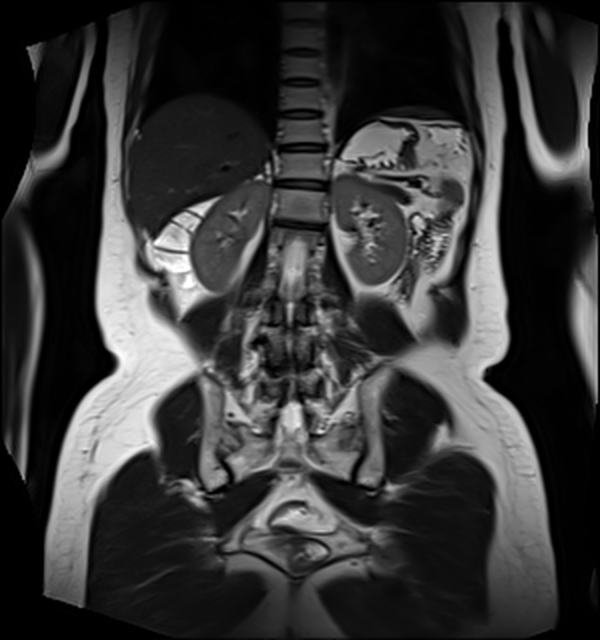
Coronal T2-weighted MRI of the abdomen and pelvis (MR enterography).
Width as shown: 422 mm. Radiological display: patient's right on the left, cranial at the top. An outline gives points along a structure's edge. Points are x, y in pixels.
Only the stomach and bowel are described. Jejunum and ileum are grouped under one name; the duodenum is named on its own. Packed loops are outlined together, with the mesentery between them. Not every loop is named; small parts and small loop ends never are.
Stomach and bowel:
- Stomach: outline (378, 118) (407, 122) (417, 130) (419, 139) (413, 148) (415, 165) (411, 169) (358, 169) (353, 163) (340, 159) (340, 150) (352, 132)
- Small intestine: outline (436, 214) (445, 214) (451, 218) (449, 251) (431, 273) (426, 273) (418, 248) (428, 229) (424, 220) (427, 222)
- Ascending colon: outline (200, 202) (211, 202) (211, 205) (191, 236) (189, 255) (195, 274) (195, 287) (184, 289) (179, 275) (168, 273) (156, 263) (150, 242) (176, 212)
- Descending colon: outline (412, 214) (419, 214) (427, 229) (419, 240) (417, 248) (419, 265) (415, 270) (417, 274) (415, 299) (411, 305) (406, 305) (396, 299) (394, 282) (396, 274) (412, 257) (410, 255) (410, 244) (414, 237) (414, 230) (410, 225); outline (438, 126) (459, 128) (465, 138) (465, 151) (454, 153) (451, 149) (438, 145) (430, 137) (430, 132)
- Sigmoid colon: outline (302, 500) (322, 516) (335, 516) (339, 522) (337, 529) (331, 535) (304, 535) (298, 531) (296, 522) (304, 507)
- Rectum: outline (290, 500) (303, 502) (295, 527) (287, 531) (270, 531) (266, 525) (268, 516) (280, 504); outline (300, 538) (325, 542) (331, 548) (329, 557) (323, 563) (305, 571) (294, 571) (288, 563) (288, 556) (294, 553) (294, 546) (288, 542)